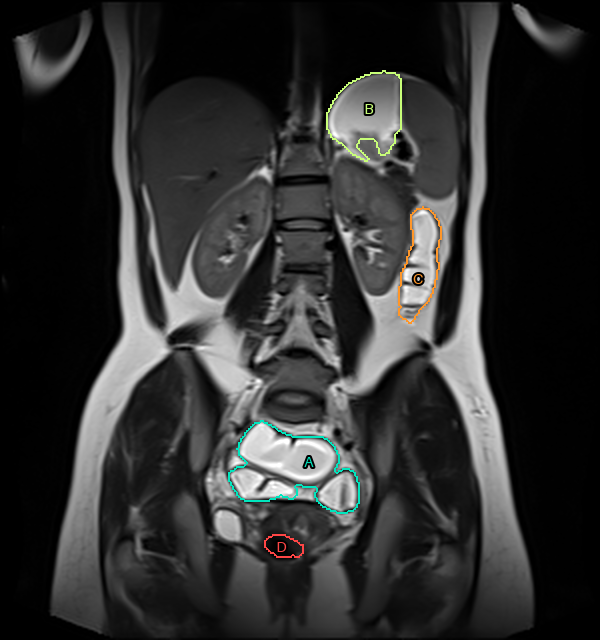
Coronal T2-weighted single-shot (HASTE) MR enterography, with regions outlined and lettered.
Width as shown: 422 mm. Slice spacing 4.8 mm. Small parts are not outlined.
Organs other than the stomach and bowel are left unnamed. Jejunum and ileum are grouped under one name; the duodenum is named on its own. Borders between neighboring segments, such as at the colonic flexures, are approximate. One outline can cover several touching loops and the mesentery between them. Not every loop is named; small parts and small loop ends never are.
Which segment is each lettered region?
A: sigmoid colon
B: stomach
C: descending colon
D: rectum